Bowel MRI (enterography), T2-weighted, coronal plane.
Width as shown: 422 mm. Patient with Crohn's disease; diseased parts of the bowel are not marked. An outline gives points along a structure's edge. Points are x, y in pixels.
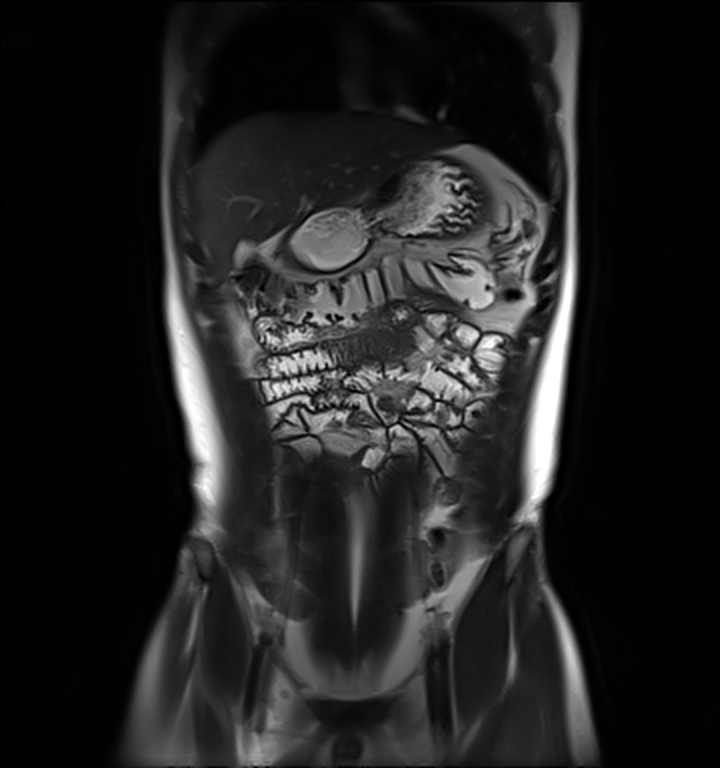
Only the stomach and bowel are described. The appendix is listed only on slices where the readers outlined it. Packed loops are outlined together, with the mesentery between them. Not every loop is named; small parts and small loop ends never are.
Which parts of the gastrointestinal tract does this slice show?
This slice shows the stomach on both sides of the midline, the small intestine on both sides of the midline, the transverse colon on both sides of the midline, the descending colon to the left of the midline and the sigmoid colon to the left of the midline.
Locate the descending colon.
Outline 534,218 539,220 539,241 535,251 523,262 527,297 506,303 492,273 490,258.
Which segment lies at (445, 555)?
Sigmoid colon.
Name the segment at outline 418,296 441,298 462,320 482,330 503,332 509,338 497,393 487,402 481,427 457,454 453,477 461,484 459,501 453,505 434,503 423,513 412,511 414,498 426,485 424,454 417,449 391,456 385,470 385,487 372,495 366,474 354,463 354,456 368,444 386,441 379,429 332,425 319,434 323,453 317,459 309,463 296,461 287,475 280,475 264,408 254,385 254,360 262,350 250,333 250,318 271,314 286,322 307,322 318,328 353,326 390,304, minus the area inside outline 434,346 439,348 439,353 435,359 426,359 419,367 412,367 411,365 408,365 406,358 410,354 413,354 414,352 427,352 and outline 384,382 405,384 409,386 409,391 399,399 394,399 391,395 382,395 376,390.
Small intestine.
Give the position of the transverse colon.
Outline 456,248 483,250 497,288 497,297 489,309 470,311 441,297 418,295 390,303 353,325 318,327 307,321 286,321 271,313 248,317 230,289 232,274 250,256 259,256 286,278 313,282 375,264 384,254 411,254 445,264 448,252; outline 496,176 515,182 539,208 541,221 534,217 513,239 490,251 488,228 492,227.
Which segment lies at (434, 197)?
Stomach.